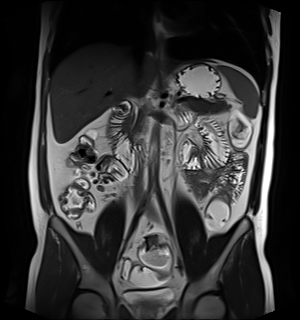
Coronal T2-weighted MRI of the abdomen and pelvis (MR enterography).
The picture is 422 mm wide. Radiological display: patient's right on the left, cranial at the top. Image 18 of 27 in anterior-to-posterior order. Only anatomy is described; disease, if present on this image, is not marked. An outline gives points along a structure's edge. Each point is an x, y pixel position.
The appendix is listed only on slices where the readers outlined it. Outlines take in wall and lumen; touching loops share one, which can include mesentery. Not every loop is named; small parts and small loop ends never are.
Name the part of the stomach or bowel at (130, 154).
Duodenum.
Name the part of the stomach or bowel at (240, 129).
Descending colon.
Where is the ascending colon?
Outline 71,183 73,183 82,192 83,204 80,199 78,199 70,201 64,205 60,205 58,196 64,190 65,187; outline 82,134 95,139 94,148 97,155 96,161 89,164 85,163 80,166 70,167 66,164 66,159 69,153 75,148 78,138.
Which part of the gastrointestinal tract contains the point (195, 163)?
Small bowel.
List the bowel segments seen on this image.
Seen on this image: the stomach on the patient's left, the duodenum on both sides of the midline, the small bowel on both sides of the midline, the cecum on the patient's right, the ascending colon on the patient's right, the descending colon on the patient's left and the sigmoid colon.